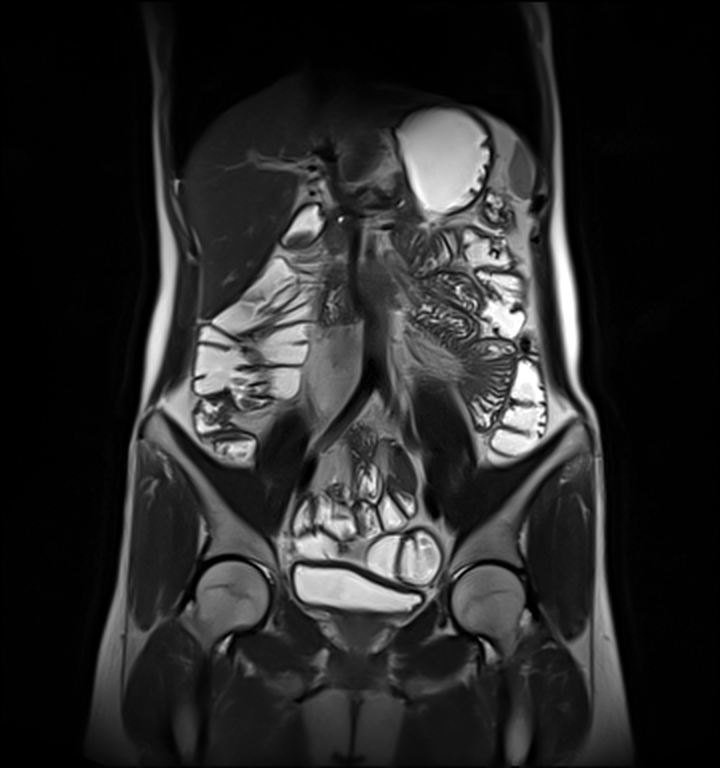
Magnetic resonance enterography at 3 T, coronal T2 HASTE.
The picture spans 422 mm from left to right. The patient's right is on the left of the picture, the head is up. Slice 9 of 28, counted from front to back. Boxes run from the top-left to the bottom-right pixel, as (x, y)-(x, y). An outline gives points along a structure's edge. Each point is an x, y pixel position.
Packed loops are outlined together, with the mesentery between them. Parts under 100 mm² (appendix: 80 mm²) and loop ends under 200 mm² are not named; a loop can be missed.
This slice shows the stomach to the left of the midline, the duodenum on both sides of the midline, the small intestine on both sides of the midline, the cecum to the right of the midline, the ascending colon to the right of the midline, the transverse colon on both sides of the midline, the descending colon to the left of the midline and the sigmoid colon.
{"stomach": "box (392, 106)-(495, 221)", "duodenum": "box (278, 202)-(327, 247); box (316, 286)-(349, 327); box (392, 232)-(419, 257)", "small intestine": "outline (194, 410) (201, 412) (202, 420) (235, 420) (242, 430) (255, 434) (259, 443) (253, 465) (240, 467) (220, 455) (212, 443) (217, 435) (200, 439) (196, 433); outline (354, 424) (365, 424) (377, 434) (373, 461) (384, 478) (394, 474) (390, 471) (390, 448) (380, 438) (399, 440) (407, 448) (417, 476) (413, 492) (417, 513) (399, 531) (382, 533) (371, 541) (363, 537) (342, 541) (333, 559) (302, 559) (292, 547) (292, 512) (304, 494) (319, 494) (334, 480) (344, 484) (352, 481) (346, 434); outline (440, 228) (455, 228) (457, 261) (483, 292) (479, 312) (483, 333) (512, 340) (529, 336) (537, 342) (539, 367) (531, 363) (519, 366) (509, 386) (507, 403) (497, 414) (497, 423) (487, 431) (474, 429) (456, 391) (462, 364) (408, 321) (414, 258) (420, 245) (416, 232)", "cecum": "outline (204, 396) (225, 396) (237, 415) (223, 421) (202, 419) (202, 412) (194, 404)", "ascending colon": "outline (210, 320) (222, 330) (241, 338) (253, 352) (261, 370) (261, 389) (269, 405) (249, 413) (238, 413) (225, 395) (198, 397) (192, 393) (190, 372) (196, 330) (202, 322)", "transverse colon": "outline (274, 256) (285, 258) (309, 280) (317, 297) (311, 347) (301, 366) (299, 387) (285, 399) (270, 403) (262, 389) (262, 370) (254, 352) (241, 337) (222, 329) (212, 318) (237, 300); outline (486, 190) (499, 194) (515, 218) (505, 241) (527, 280) (525, 323) (515, 339) (484, 333) (480, 325) (484, 292) (458, 257) (456, 226) (478, 219) (478, 206)", "descending colon": "outline (522, 364) (537, 366) (543, 378) (547, 394) (545, 433) (529, 451) (509, 463) (490, 463) (490, 428) (500, 423) (498, 414) (510, 401) (510, 386)", "sigmoid colon": "box (338, 526)-(443, 587)"}